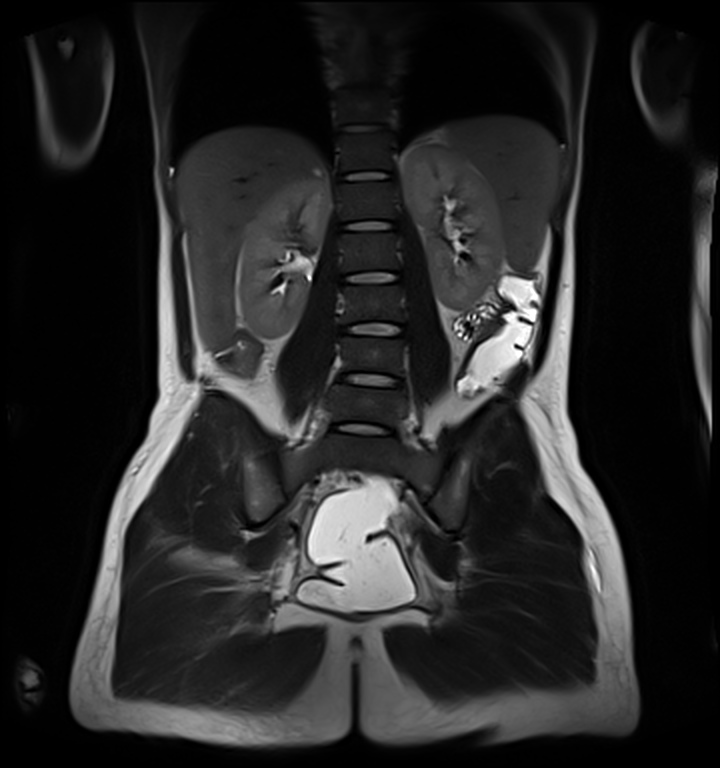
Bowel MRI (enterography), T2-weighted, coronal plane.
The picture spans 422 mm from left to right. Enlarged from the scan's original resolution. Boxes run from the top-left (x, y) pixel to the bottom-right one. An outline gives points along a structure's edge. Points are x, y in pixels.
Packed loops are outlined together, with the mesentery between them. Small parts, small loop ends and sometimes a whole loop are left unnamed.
Seen on this image: the small intestine (jejunum and ileum) on the left side, the ascending colon on the right side, the descending colon on the left side, the sigmoid colon and the rectum.
{"small intestine (jejunum and ileum)": "box (452, 298) to (499, 343)", "ascending colon": "box (216, 328) to (265, 381)", "descending colon": "outline 502,272 537,278 541,292 539,315 523,357 485,391 464,399 454,391 454,378 468,348 489,336 498,325 500,300 494,286", "sigmoid colon": "box (308, 476) to (399, 541)", "rectum": "box (294, 530) to (417, 617)"}